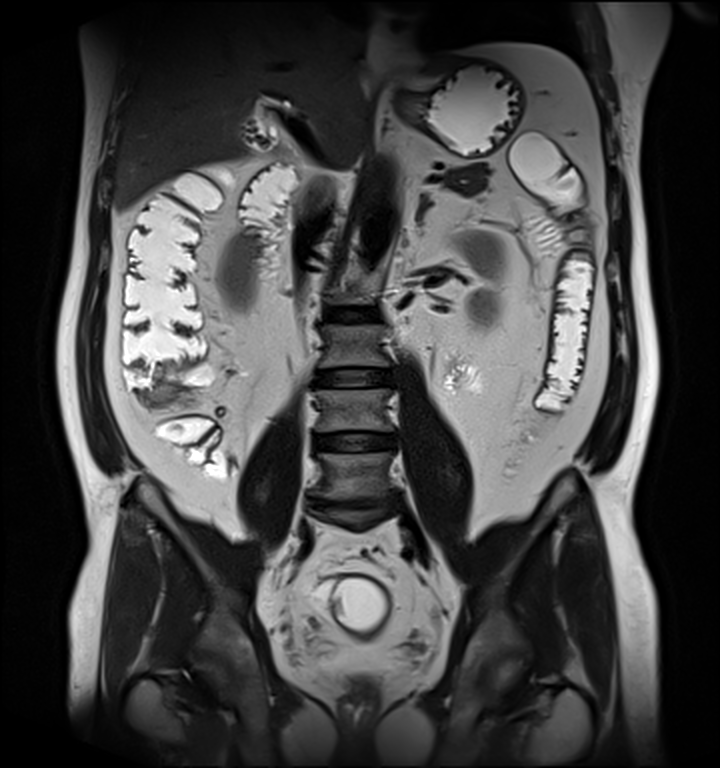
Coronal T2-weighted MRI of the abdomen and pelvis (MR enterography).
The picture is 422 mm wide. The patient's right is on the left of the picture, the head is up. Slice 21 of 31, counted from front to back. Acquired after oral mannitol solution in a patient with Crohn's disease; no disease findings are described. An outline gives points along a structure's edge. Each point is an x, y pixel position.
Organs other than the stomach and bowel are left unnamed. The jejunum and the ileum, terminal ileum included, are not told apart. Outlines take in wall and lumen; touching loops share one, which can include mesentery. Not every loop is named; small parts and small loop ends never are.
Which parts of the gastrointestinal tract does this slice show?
This slice shows the stomach to the left of the midline, the duodenum to the right of the midline, the small intestine (jejunum and ileum) on both sides of the midline, the appendix to the right of the midline, the cecum to the right of the midline, the ascending colon to the right of the midline, the descending colon to the left of the midline, the sigmoid colon and the rectum.
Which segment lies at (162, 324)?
Ascending colon.
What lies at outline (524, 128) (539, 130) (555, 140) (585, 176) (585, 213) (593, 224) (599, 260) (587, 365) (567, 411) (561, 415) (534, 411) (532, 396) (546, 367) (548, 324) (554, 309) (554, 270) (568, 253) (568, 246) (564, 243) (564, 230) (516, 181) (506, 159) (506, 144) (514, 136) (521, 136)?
Descending colon.
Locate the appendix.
Outline (226, 448) (229, 448) (237, 456) (237, 463) (239, 464) (239, 467) (233, 472) (233, 477) (228, 475) (228, 466) (224, 459) (224, 450).
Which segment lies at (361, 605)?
Sigmoid colon.
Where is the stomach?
Outline (462, 58) (495, 60) (525, 90) (521, 125) (509, 141) (485, 157) (458, 157) (406, 123) (408, 90) (431, 90) (440, 83) (442, 72).